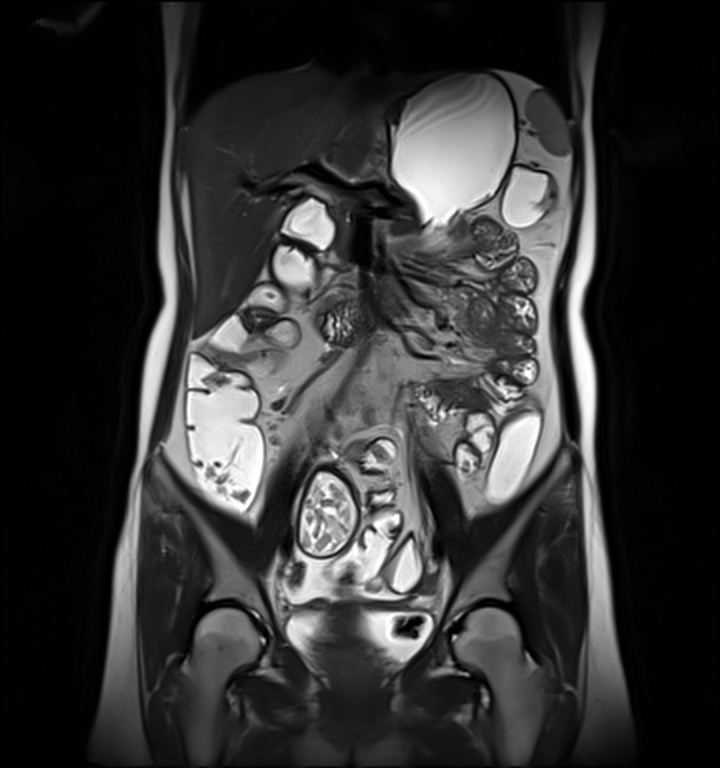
Bowel MRI (enterography), T2-weighted, coronal plane.
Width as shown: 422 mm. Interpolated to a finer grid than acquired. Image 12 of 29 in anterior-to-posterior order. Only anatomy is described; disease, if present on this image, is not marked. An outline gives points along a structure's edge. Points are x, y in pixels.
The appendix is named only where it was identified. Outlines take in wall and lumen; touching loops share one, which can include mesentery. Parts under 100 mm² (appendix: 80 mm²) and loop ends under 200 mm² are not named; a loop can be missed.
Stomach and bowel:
- Stomach: outline 280,238 299,240 317,250 319,285 303,297 280,289 270,279 268,256; outline 458,70 487,70 509,86 519,118 515,165 491,201 456,215 449,227 428,237 428,228 416,221 414,206 388,177 386,122 408,96 432,80
- Duodenum: outline 304,194 323,198 337,222 337,239 327,251 318,251 299,239 282,237 278,233 278,222 284,210; outline 344,294 351,294 365,306 369,323 351,345 328,345 314,325 314,316 324,300; outline 392,278 395,278 399,282 401,289 405,292 405,295 411,304 409,309 404,309 400,303 400,300 398,299 398,296 396,295 395,301 397,302 397,309 399,310 397,315 388,313 384,309 384,304 380,299 380,292 382,290 387,292 388,290 392,289 392,286 390,285 390,280; outline 412,238 421,238 423,247 416,249 411,255 400,257 396,244 402,240 411,240
- Jejunum/ileum: outline 320,464 341,468 357,488 358,534 368,529 368,518 380,510 399,510 403,514 395,542 395,547 399,547 373,589 365,583 354,585 347,577 330,581 326,568 333,559 312,559 296,549 300,500 308,478; outline 474,214 487,214 513,232 519,238 521,255 537,266 539,283 533,301 539,316 535,334 539,377 521,390 517,407 495,430 493,447 483,456 477,473 460,479 450,465 452,446 462,435 460,422 450,419 430,427 412,388 414,384 431,384 442,378 475,376 484,371 492,352 474,345 446,325 460,315 458,300 444,299 433,285 420,281 410,262 420,254 451,250 454,228 460,220, minus the area inside outline 464,264 469,264 487,275 485,277 470,277 460,269 460,266
- Cecum: outline 214,466 227,468 252,484 261,482 257,490 261,494 259,509 251,521 237,511 222,509 198,485 196,472
- Ascending colon: outline 196,348 220,366 241,368 244,376 253,378 261,394 257,423 265,436 265,467 259,483 221,465 194,471 190,463 182,406 186,360 190,350; outline 278,316 289,316 299,326 297,345 281,353 270,349 264,337
- Transverse colon: outline 260,280 269,280 283,290 291,307 269,324 263,336 267,347 279,356 277,365 248,377 241,367 220,365 208,357 200,340 227,318; outline 516,164 547,170 557,184 553,205 529,227 506,225 498,211 502,190
- Descending colon: outline 528,396 533,396 541,404 543,412 543,431 537,453 525,447 516,451 505,445 496,445 496,430 524,407
- Sigmoid colon: outline 372,436 393,436 399,442 399,453 389,462 389,467 377,475 364,473 344,457 344,446 348,442 359,442 362,438 369,440; outline 368,490 391,490 395,494 395,505 370,515 364,505 364,494; outline 408,532 415,536 415,545 423,556 423,575 413,589 394,593 382,576; outline 498,448 516,452 525,448 533,461 515,493 507,501 494,505 482,497 482,492 488,464